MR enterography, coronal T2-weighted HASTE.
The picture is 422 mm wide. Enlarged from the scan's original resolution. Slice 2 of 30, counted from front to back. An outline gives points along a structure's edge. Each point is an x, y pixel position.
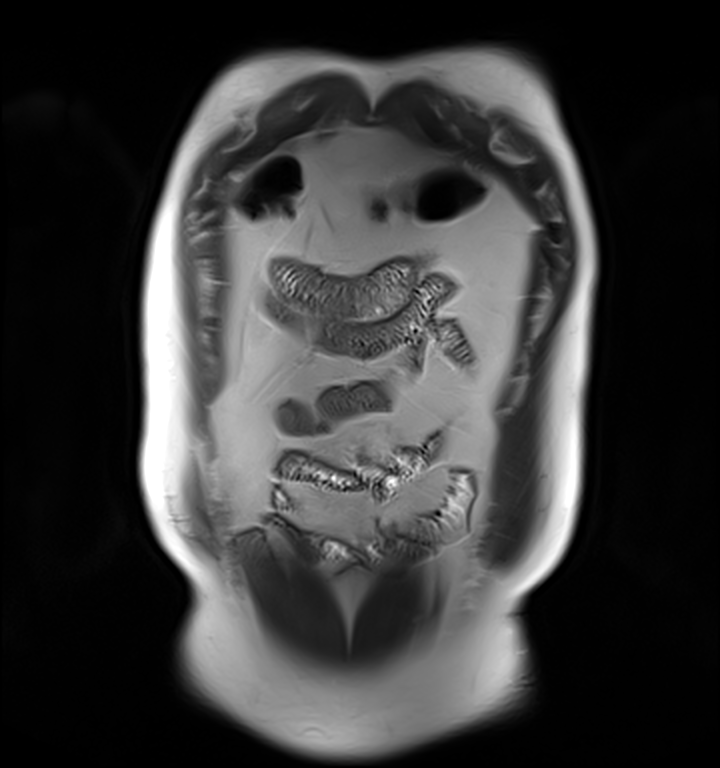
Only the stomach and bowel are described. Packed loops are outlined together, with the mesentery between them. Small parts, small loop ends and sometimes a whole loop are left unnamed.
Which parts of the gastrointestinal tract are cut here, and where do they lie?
Small bowel, 5 separate parts: outline 254,526 267,530 271,551 246,551 232,557 232,540 236,534; outline 396,254 431,254 433,265 427,273 443,274 457,284 455,295 439,308 439,313 455,318 465,332 475,352 471,365 452,367 444,359 440,342 431,335 427,336 423,371 417,375 410,373 409,365 398,363 397,349 365,361 314,351 313,335 298,339 262,311 262,290 272,287 268,268 274,260 301,260 328,276 345,278 365,274, minus the area inside outline 272,290 274,292 277,292 280,296 283,296 288,302 291,302 294,306 297,306 298,308 301,308 306,314 311,314 313,317 308,317 307,315 304,315 303,313 296,313 295,311 292,311 287,305 284,305 283,303 280,303 276,299 276,296 272,293 and outline 346,316 361,316 363,319 360,319 359,321 348,321 347,319 344,319; outline 450,466 469,468 475,474 477,499 469,514 467,539 442,545 439,555 373,567 352,563 336,575 325,563 304,561 290,542 264,521 274,511 270,505 272,486 281,484 293,500 293,507 279,512 286,520 302,530 355,542 356,528 366,518 407,520 435,506 448,481 446,468; outline 434,430 441,430 445,436 441,457 419,487 402,489 385,505 374,503 367,491 320,491 305,483 278,479 272,473 276,460 288,448 299,448 334,466 345,466 346,458 360,450 377,460 389,454 394,444 421,444; outline 358,380 383,380 391,392 393,409 387,413 366,411 342,419 329,433 286,435 278,429 274,412 282,400 295,398 313,408 316,396 324,388 334,384 347,386.
The transverse colon appears in 3 parts: outline 278,152 291,152 303,164 305,179 297,198 297,217 248,221 236,215 228,205 230,200 258,164; outline 378,196 385,198 391,206 385,223 374,223 368,213 370,202; outline 440,166 467,170 487,184 489,193 481,205 453,223 426,225 416,221 411,213 400,211 398,198 424,172.